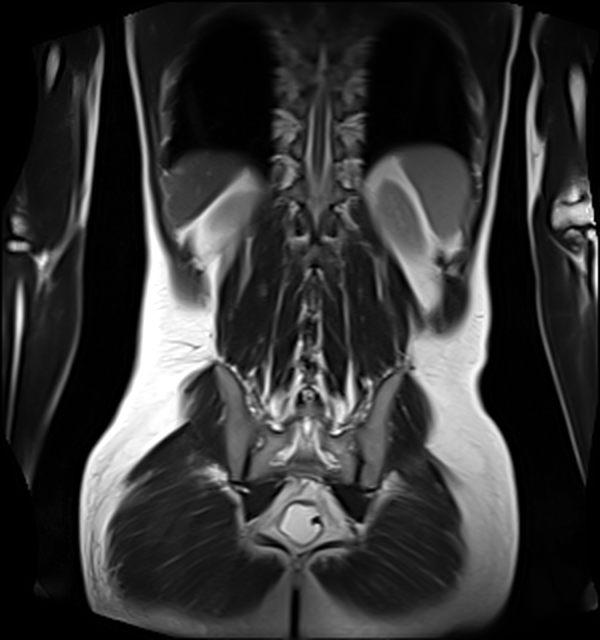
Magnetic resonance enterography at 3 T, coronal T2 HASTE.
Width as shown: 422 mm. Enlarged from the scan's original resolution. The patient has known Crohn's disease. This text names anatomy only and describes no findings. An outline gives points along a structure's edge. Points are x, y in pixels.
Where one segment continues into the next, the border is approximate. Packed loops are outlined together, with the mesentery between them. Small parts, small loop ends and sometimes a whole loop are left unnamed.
Seen on this image: the rectum.
{"rectum": "outline (296, 498) (313, 500) (321, 510) (323, 533) (309, 547) (292, 545) (276, 529) (278, 514) (290, 500)"}